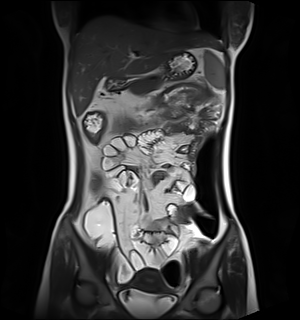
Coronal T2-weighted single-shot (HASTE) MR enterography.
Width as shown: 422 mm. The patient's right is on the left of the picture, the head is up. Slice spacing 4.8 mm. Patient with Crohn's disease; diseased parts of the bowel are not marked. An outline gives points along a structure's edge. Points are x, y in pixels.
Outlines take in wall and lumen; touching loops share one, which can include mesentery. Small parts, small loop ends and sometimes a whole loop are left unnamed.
Seen on this image: the stomach on both sides of the midline, the small intestine (jejunum and ileum) on both sides of the midline, the ascending colon on the patient's right, the transverse colon on both sides of the midline, the descending colon on the patient's left and the sigmoid colon.
Gastrointestinal tract on this slice:
- Stomach: outline (109, 77) (127, 79) (129, 80) (129, 82) (126, 87) (121, 90) (119, 93) (111, 93) (108, 92) (103, 86) (104, 82); outline (183, 51) (189, 52) (195, 57) (197, 61) (195, 70) (190, 76) (184, 79) (167, 80) (165, 77) (166, 61) (174, 54)
- Small intestine (jejunum and ileum): outline (176, 108) (183, 108) (186, 111) (190, 112) (187, 115) (193, 121) (196, 121) (198, 117) (205, 120) (216, 120) (219, 118) (214, 132) (211, 132) (203, 138) (196, 152) (193, 182) (196, 189) (194, 201) (197, 212) (193, 218) (194, 228) (192, 230) (185, 226) (180, 229) (178, 246) (170, 256) (165, 259) (158, 269) (148, 266) (144, 267) (133, 275) (131, 280) (123, 284) (119, 284) (116, 281) (119, 267) (113, 255) (114, 248) (102, 249) (95, 246) (94, 242) (87, 236) (82, 227) (83, 215) (88, 209) (96, 205) (100, 199) (107, 197) (111, 202) (118, 246) (128, 258) (129, 251) (133, 248) (130, 238) (130, 231) (133, 225) (136, 224) (144, 230) (156, 230) (157, 227) (154, 221) (167, 215) (165, 208) (169, 203) (178, 205) (184, 203) (180, 195) (165, 192) (165, 189) (169, 188) (178, 175) (185, 171) (180, 165) (187, 159) (187, 157) (185, 154) (177, 153) (176, 150) (181, 145) (188, 144) (193, 136) (179, 132) (170, 136) (164, 136) (163, 143) (149, 155) (144, 154) (137, 146) (127, 149) (123, 153) (123, 159) (121, 162) (128, 166) (136, 167) (136, 173) (140, 180) (137, 190) (127, 188) (123, 191) (116, 192) (110, 187) (110, 179) (105, 175) (105, 172) (101, 167) (101, 158) (103, 156) (102, 148) (112, 138) (121, 136) (125, 132) (124, 130) (120, 129) (120, 125) (127, 120) (132, 120) (137, 124) (137, 130) (130, 132) (133, 134) (137, 134) (149, 129) (160, 128) (168, 122) (177, 123) (181, 121) (182, 117) (177, 119) (164, 117) (164, 113) (166, 111); outline (156, 170) (165, 170) (168, 175) (155, 184) (152, 180) (152, 174)
- Ascending colon: outline (93, 173) (99, 174) (102, 180) (101, 185) (96, 192) (93, 192) (90, 189) (89, 185)
- Transverse colon: outline (89, 111) (101, 111) (106, 118) (107, 124) (100, 136) (98, 144) (96, 145) (92, 144) (89, 139) (86, 137) (81, 125) (82, 118) (85, 113); outline (190, 83) (208, 87) (215, 92) (216, 98) (222, 104) (222, 113) (218, 118) (205, 119) (198, 116) (200, 109) (198, 107) (195, 110) (195, 112) (191, 113) (183, 107) (163, 107) (154, 103) (154, 98) (161, 91) (174, 85)
- Descending colon: outline (210, 137) (215, 138) (217, 141) (215, 149) (214, 182) (215, 194) (218, 200) (217, 214) (219, 218) (204, 212) (204, 210) (196, 199) (197, 189) (194, 182) (194, 178) (197, 172) (197, 152)
- Sigmoid colon: outline (171, 259) (178, 260) (181, 265) (181, 281) (177, 287) (170, 286) (161, 272) (161, 268); outline (200, 212) (203, 212) (219, 219) (217, 233) (213, 238) (204, 235) (198, 227) (196, 221) (194, 220) (196, 214)